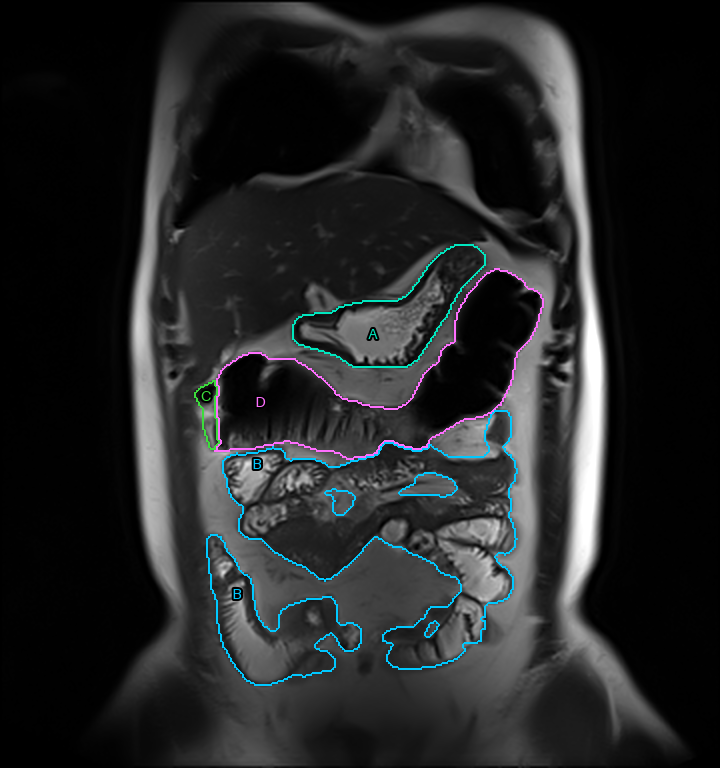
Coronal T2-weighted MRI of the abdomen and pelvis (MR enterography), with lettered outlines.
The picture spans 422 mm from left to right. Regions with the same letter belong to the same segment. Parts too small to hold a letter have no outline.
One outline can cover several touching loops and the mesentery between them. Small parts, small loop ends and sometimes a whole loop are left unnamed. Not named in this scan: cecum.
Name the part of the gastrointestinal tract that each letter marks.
A: stomach
B: small bowel
C: ascending colon
D: transverse colon